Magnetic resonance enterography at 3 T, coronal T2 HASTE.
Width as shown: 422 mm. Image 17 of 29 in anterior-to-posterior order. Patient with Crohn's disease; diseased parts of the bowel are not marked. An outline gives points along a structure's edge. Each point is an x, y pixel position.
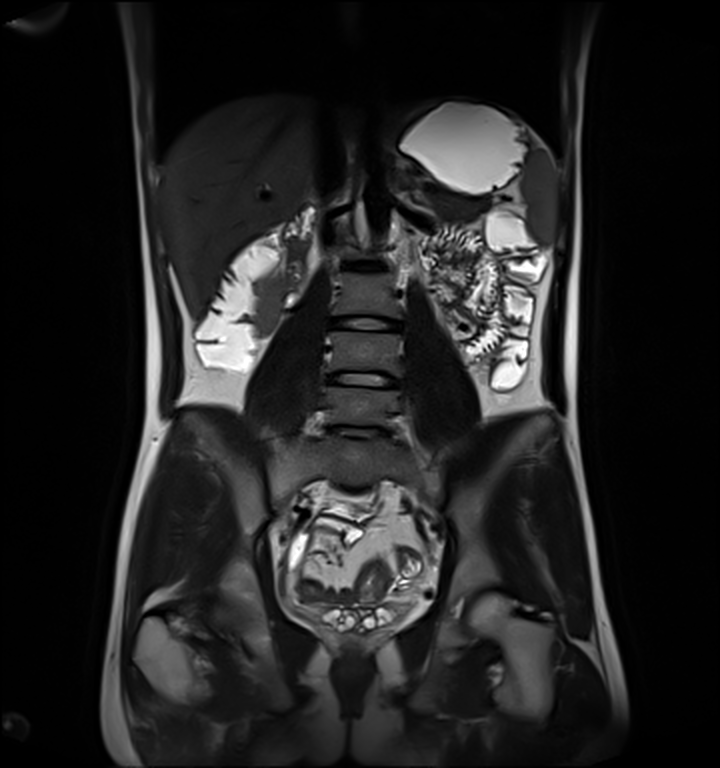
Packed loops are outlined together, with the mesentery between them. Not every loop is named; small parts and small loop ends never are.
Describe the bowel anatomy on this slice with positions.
The stomach is seen at outline (444, 100) (493, 104) (525, 126) (529, 155) (521, 173) (507, 187) (481, 197) (462, 195) (444, 187) (417, 163) (398, 153) (396, 142) (404, 128).
The duodenum lies at outline (304, 204) (315, 204) (317, 208) (311, 240) (313, 247) (307, 254) (305, 283) (299, 286) (295, 303) (286, 309) (286, 244) (278, 228).
The small intestine appears in 3 parts: outline (318, 512) (353, 518) (365, 526) (363, 537) (353, 547) (344, 547) (335, 535) (316, 531) (303, 561) (297, 567) (290, 567) (286, 559) (290, 540) (296, 532) (309, 528); outline (398, 544) (417, 550) (423, 562) (417, 583) (405, 593) (366, 599) (355, 607) (304, 603) (296, 597) (296, 580) (315, 580) (325, 588) (326, 594) (330, 586) (335, 586) (341, 594) (344, 586) (354, 587) (362, 564) (376, 558) (385, 562) (395, 574) (398, 564) (394, 546); outline (446, 222) (479, 230) (483, 245) (497, 260) (501, 272) (499, 311) (505, 333) (491, 359) (481, 365) (472, 365) (450, 335) (444, 314) (428, 289) (428, 276) (418, 261) (420, 238).
The ascending colon occupies outline (268, 230) (279, 234) (283, 255) (279, 265) (253, 286) (257, 296) (253, 316) (259, 334) (257, 361) (247, 373) (206, 369) (194, 353) (192, 328) (204, 315) (228, 262) (246, 242).
The descending colon is seen at outline (494, 206) (503, 206) (519, 214) (529, 235) (547, 256) (547, 269) (541, 281) (531, 286) (535, 294) (535, 315) (529, 336) (527, 373) (523, 381) (505, 395) (494, 393) (488, 387) (490, 360) (506, 333) (500, 311) (502, 272) (498, 258) (486, 247) (482, 233) (482, 220).
The sigmoid colon occupies outline (336, 502) (347, 502) (348, 504) (357, 504) (362, 508) (371, 508) (373, 517) (365, 525) (362, 525) (349, 515) (320, 511) (322, 508).